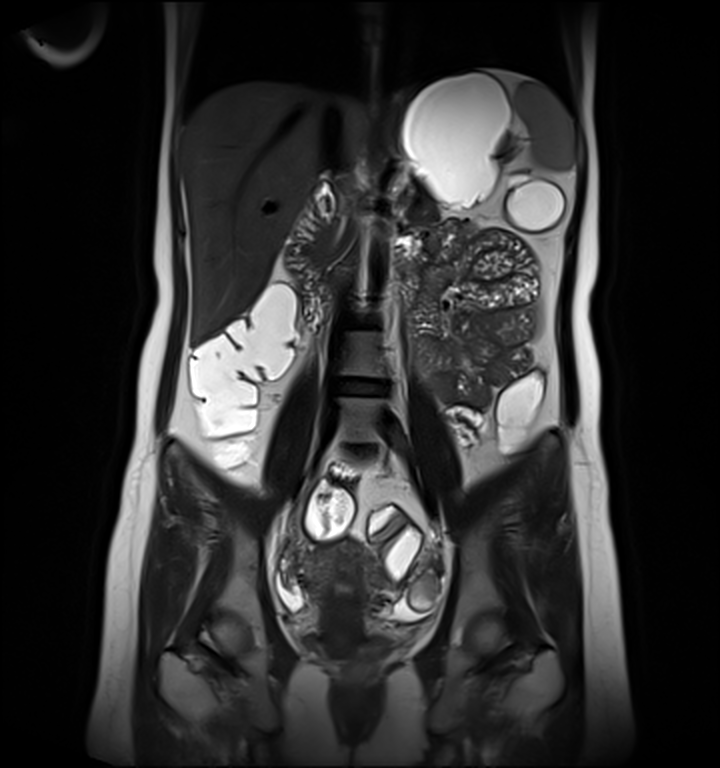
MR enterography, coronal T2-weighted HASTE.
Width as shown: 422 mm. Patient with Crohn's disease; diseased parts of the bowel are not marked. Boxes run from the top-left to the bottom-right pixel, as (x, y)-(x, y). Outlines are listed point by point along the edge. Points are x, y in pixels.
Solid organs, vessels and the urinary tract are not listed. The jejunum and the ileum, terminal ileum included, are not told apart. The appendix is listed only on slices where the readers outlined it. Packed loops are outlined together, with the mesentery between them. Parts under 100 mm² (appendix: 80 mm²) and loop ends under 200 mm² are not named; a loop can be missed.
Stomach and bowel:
- Stomach: box (396, 70)-(513, 213)
- Duodenum: outline (320, 180) (331, 182) (337, 196) (337, 213) (305, 250) (307, 261) (321, 272) (321, 281) (331, 292) (327, 323) (317, 335) (312, 335) (300, 325) (298, 280) (284, 269) (282, 252) (290, 245) (290, 230) (298, 212); box (386, 226)-(425, 309)
- Small intestine: box (302, 478)-(357, 541); box (408, 218)-(541, 449)
- Ascending colon: outline (274, 280) (287, 282) (297, 294) (301, 339) (297, 355) (283, 377) (261, 386) (259, 421) (253, 432) (253, 463) (247, 473) (232, 475) (218, 465) (210, 442) (200, 433) (186, 381) (186, 360) (192, 348) (245, 314) (264, 286)
- Transverse colon: outline (518, 172) (531, 176) (529, 181) (521, 189) (506, 193) (508, 191) (508, 178)
- Descending colon: box (494, 366)-(547, 453); box (502, 178)-(567, 233)
- Sigmoid colon: box (326, 460)-(361, 489); box (366, 502)-(425, 583)